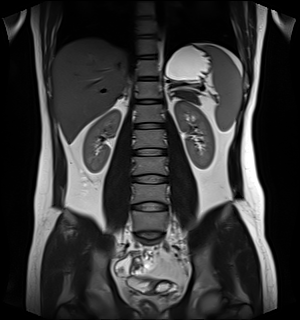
Magnetic resonance enterography at 3 T, coronal T2 HASTE.
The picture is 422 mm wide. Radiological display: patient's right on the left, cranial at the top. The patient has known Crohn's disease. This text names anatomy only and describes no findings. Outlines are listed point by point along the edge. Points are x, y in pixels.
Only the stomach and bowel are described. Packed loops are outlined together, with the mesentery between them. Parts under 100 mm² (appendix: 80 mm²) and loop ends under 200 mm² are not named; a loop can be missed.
This slice shows the stomach on the patient's left, the small intestine, the sigmoid colon on both sides of the midline and the rectum.
The stomach occupies outline 188,44 192,44 204,50 210,56 211,67 209,72 198,82 176,81 169,79 164,74 164,65 166,61 175,50.
Small intestine: outline 144,249 150,249 152,251 152,267 150,269 146,270 140,276 131,274 126,277 120,277 115,274 114,265 118,260 123,258 131,251.
The sigmoid colon is seen at outline 131,275 154,279 166,279 176,283 177,289 173,292 167,291 156,294 143,294 125,283 126,278.
The rectum is seen at outline 144,299 149,300 156,306 157,312 154,315 148,316 140,308 139,302.